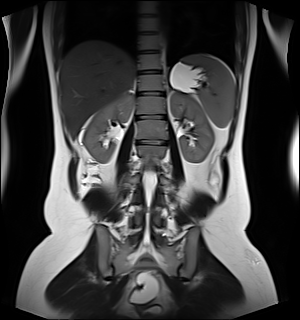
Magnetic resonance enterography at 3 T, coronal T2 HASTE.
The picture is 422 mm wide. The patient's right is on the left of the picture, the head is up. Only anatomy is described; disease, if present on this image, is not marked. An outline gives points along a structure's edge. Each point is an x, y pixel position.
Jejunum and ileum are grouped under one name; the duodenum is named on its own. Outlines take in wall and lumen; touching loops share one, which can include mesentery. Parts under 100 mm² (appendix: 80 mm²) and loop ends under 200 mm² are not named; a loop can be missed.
The stomach lies at outline (178, 61) (200, 66) (204, 69) (207, 77) (206, 82) (195, 92) (184, 93) (169, 86) (169, 71).
The ascending colon is seen at outline (88, 156) (90, 156) (98, 163) (99, 175) (102, 182) (100, 185) (85, 191) (81, 188) (80, 176) (84, 161).
The descending colon appears in 2 parts: outline (215, 148) (218, 149) (218, 154) (215, 160) (215, 165) (212, 166) (209, 163) (209, 160); outline (212, 171) (216, 172) (218, 175) (218, 184) (215, 187) (212, 186) (209, 182) (209, 174).
Sigmoid colon: outline (144, 271) (151, 273) (157, 280) (148, 283) (138, 284) (135, 280) (135, 277) (139, 272).
Rectum: outline (157, 281) (159, 282) (160, 290) (158, 295) (150, 303) (157, 303) (161, 305) (162, 311) (158, 315) (146, 317) (141, 316) (138, 312) (138, 309) (128, 302) (128, 296) (137, 284) (143, 285).